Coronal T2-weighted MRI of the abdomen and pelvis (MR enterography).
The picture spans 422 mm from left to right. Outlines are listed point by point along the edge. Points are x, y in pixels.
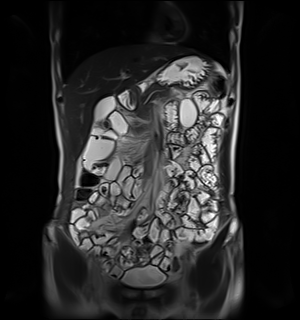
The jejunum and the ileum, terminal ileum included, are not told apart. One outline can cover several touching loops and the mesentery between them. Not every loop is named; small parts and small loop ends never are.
Seen on this image: the stomach on both sides of the midline, the small intestine on both sides of the midline, the cecum to the right of the midline, the ascending colon to the right of the midline, the transverse colon on both sides of the midline and the sigmoid colon to the left of the midline.
{"stomach": "outline 126,88 133,90 136,96 137,107 134,111 126,110 119,105 115,98 115,95 118,92; outline 142,81 146,82 147,84 147,88 144,92 141,92 136,86 138,83; outline 189,54 196,54 210,61 214,66 211,75 200,86 186,91 177,87 160,85 154,80 155,75 171,61", "small intestine": "outline 199,89 209,89 214,93 216,98 220,101 219,111 224,115 221,132 217,140 217,159 213,166 213,171 217,177 218,192 222,206 222,209 219,212 218,227 216,230 214,230 212,237 208,240 196,241 194,237 192,242 176,239 173,245 172,271 165,272 152,265 135,265 127,269 119,278 111,277 102,269 100,261 96,256 89,251 80,249 74,244 68,232 70,211 77,204 85,202 101,181 110,183 114,182 120,177 124,166 135,166 141,164 143,166 143,171 140,176 142,192 129,210 129,213 122,217 117,215 112,210 108,209 107,214 98,217 90,224 87,230 97,234 113,231 118,236 125,230 129,221 136,218 142,207 144,207 147,213 151,216 155,209 154,203 157,194 169,179 164,169 165,162 161,157 162,148 165,144 166,135 168,132 164,125 164,112 165,114 167,113 165,107 166,103 171,100 176,100 178,102 175,108 177,110 177,122 179,129 183,132 194,126 200,115 199,106 192,98 193,93, minus the area inside outline 186,147 189,148 189,154 186,160 187,167 184,168 182,165 176,160 176,159 181,155 183,150, outline 174,215 177,216 178,217 178,218 179,219 179,222 180,223 180,224 179,225 178,225 177,226 175,226 176,221 175,220 and outline 130,237 131,237 131,239 130,240 130,244 126,244 125,245 123,245 118,250 118,251 117,251 117,246 118,246 119,245 120,245 121,244 124,243 125,241 126,241", "cecum": "outline 88,187 91,188 92,190 91,194 79,203 77,202 76,193 80,189", "ascending colon": "outline 82,169 96,176 98,179 98,183 92,187 82,187 77,192 77,189 81,187 79,184 79,177", "transverse colon": "outline 113,109 116,109 124,116 129,124 129,128 124,135 120,136 116,140 115,154 124,160 125,162 121,167 116,179 110,181 99,179 96,175 84,169 81,164 81,153 91,130 100,121 106,118; outline 185,96 191,96 192,100 196,104 198,112 194,125 183,129 178,122 178,110 180,100; outline 219,76 223,78 224,83 227,86 227,90 223,96 219,96 210,87 212,84 212,79", "sigmoid colon": "outline 175,257 178,259 178,269 176,271 173,269 173,259"}